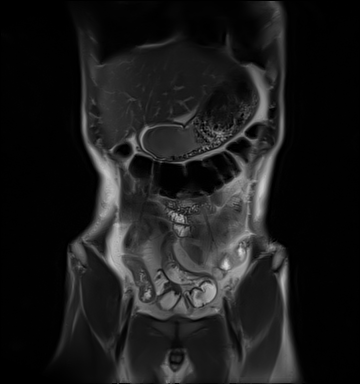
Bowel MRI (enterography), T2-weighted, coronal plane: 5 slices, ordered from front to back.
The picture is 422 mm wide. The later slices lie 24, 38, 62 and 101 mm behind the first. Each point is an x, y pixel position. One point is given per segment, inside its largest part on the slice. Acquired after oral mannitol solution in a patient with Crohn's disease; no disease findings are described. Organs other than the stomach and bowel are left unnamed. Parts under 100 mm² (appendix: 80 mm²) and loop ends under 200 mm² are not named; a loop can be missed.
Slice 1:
Stomach (229, 105), small intestine (212, 288), transverse colon (196, 178).
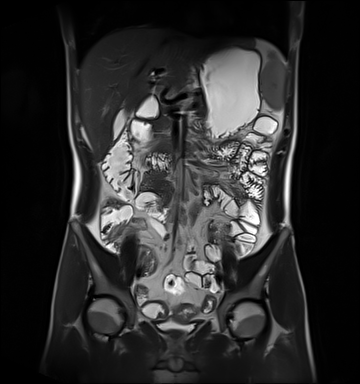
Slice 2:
Stomach (229, 76), duodenum (150, 109), small intestine (254, 220), cecum (108, 236), ascending colon (114, 212), transverse colon (117, 166), sigmoid colon (244, 243).
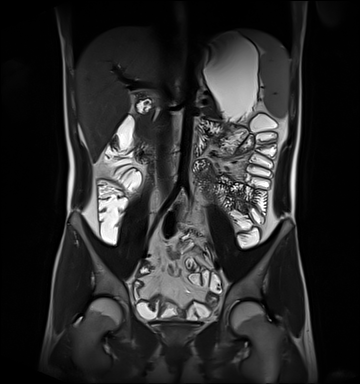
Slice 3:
Stomach (231, 65), duodenum (145, 152), small intestine (271, 151), cecum (109, 235), ascending colon (112, 201), transverse colon (119, 156), sigmoid colon (183, 243).
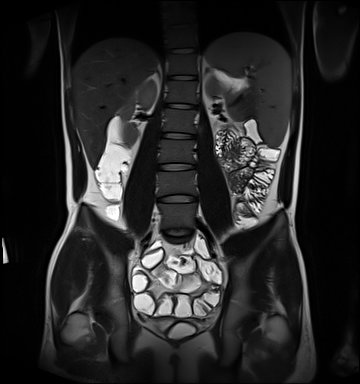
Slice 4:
Stomach (235, 84), small intestine (136, 282), ascending colon (113, 164), descending colon (251, 131), sigmoid colon (153, 262), rectum (175, 328).
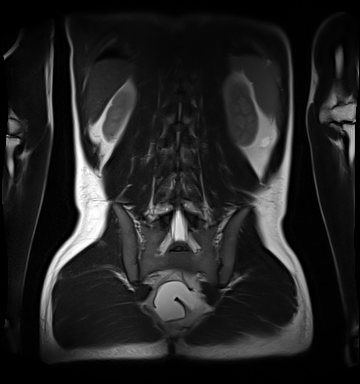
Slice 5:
Sigmoid colon (191, 300), rectum (168, 305).
In order along the tract: stomach (slices 1, 2, 3 and 4); duodenum (slices 2 and 3); small intestine (slices 1, 2, 3 and 4); cecum (slices 2 and 3); ascending colon (slices 2, 3 and 4); transverse colon (slices 1, 2 and 3); descending colon (slice 4); sigmoid colon (slices 2, 3, 4 and 5); rectum (slices 4 and 5).